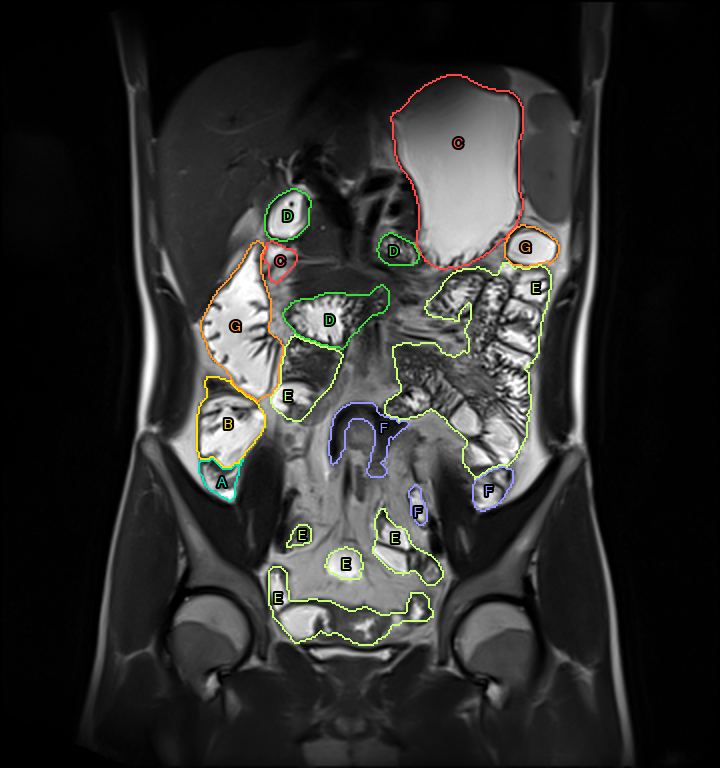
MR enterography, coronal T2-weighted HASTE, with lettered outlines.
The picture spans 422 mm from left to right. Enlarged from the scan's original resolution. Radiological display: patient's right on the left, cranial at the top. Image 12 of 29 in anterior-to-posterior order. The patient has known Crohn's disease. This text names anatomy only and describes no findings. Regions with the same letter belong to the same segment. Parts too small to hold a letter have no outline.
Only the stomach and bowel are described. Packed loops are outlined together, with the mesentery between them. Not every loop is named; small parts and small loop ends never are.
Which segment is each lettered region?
A: cecum
B: ascending colon
C: stomach
D: duodenum
E: small intestine
F: sigmoid colon
G: transverse colon